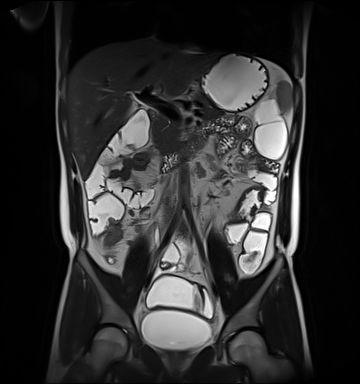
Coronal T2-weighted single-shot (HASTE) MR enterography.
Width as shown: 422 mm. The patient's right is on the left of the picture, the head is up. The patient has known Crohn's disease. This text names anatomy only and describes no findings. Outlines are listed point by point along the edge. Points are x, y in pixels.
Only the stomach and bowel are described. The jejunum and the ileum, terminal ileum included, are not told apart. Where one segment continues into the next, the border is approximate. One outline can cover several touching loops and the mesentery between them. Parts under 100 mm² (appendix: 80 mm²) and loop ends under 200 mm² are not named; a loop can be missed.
This slice shows the stomach on the left side, the duodenum, the small intestine on both sides, the cecum on the right side, the ascending colon on the right side, the descending colon on the left side and the sigmoid colon on both sides.
The stomach occupies outline (228, 52) (238, 52) (258, 59) (264, 64) (269, 74) (269, 85) (264, 94) (252, 106) (239, 112) (228, 112) (217, 108) (200, 87) (201, 77) (221, 55).
The duodenum occupies outline (205, 121) (211, 122) (211, 129) (202, 146) (196, 150) (190, 158) (183, 160) (171, 170) (161, 172) (161, 157) (172, 152) (179, 152) (195, 129).
Small intestine, 4 separate parts: outline (110, 220) (120, 222) (124, 230) (124, 234) (122, 238) (110, 248) (105, 248) (102, 244); outline (141, 151) (147, 151) (151, 155) (147, 166) (139, 171) (132, 169) (130, 177) (124, 181) (123, 184) (135, 190) (143, 190) (148, 188) (152, 188) (154, 190) (154, 196) (148, 208) (143, 213) (144, 215) (148, 214) (147, 218) (142, 218) (138, 212) (136, 212) (134, 215) (131, 215) (126, 205) (119, 197) (108, 190) (105, 190) (105, 172) (106, 174) (114, 168) (119, 168) (125, 158) (130, 157); outline (177, 237) (181, 238) (186, 244) (184, 269) (176, 272) (162, 272) (155, 275) (156, 266) (166, 246); outline (224, 114) (237, 114) (248, 117) (252, 123) (250, 138) (256, 152) (263, 158) (277, 161) (280, 164) (275, 201) (270, 205) (262, 207) (253, 215) (242, 239) (233, 245) (227, 242) (223, 233) (223, 227) (243, 191) (253, 186) (255, 183) (245, 173) (236, 168) (239, 155) (237, 148) (230, 150) (222, 157) (219, 157) (215, 151) (215, 145) (219, 136) (210, 132) (213, 120).
The cecum occupies outline (95, 218) (103, 218) (108, 221) (107, 229) (98, 238) (93, 237) (88, 224) (91, 219).
The ascending colon occupies outline (139, 108) (147, 111) (147, 117) (149, 119) (148, 142) (119, 161) (108, 164) (103, 176) (105, 181) (104, 190) (113, 194) (124, 204) (124, 216) (120, 221) (116, 219) (108, 220) (103, 217) (91, 218) (88, 221) (84, 184) (108, 141) (127, 121) (130, 115).
The descending colon appears in 2 parts: outline (259, 211) (268, 211) (272, 215) (268, 241) (260, 266) (253, 273) (246, 274) (239, 268) (237, 258) (242, 250) (242, 241) (250, 228) (255, 214); outline (269, 95) (276, 99) (288, 131) (286, 149) (282, 157) (277, 160) (260, 155) (253, 142) (253, 132) (256, 126) (253, 111) (256, 105).
The sigmoid colon lies at outline (165, 273) (178, 275) (203, 285) (214, 302) (215, 311) (213, 317) (206, 319) (195, 313) (173, 308) (159, 307) (148, 310) (145, 307) (145, 295) (152, 282) (159, 275).